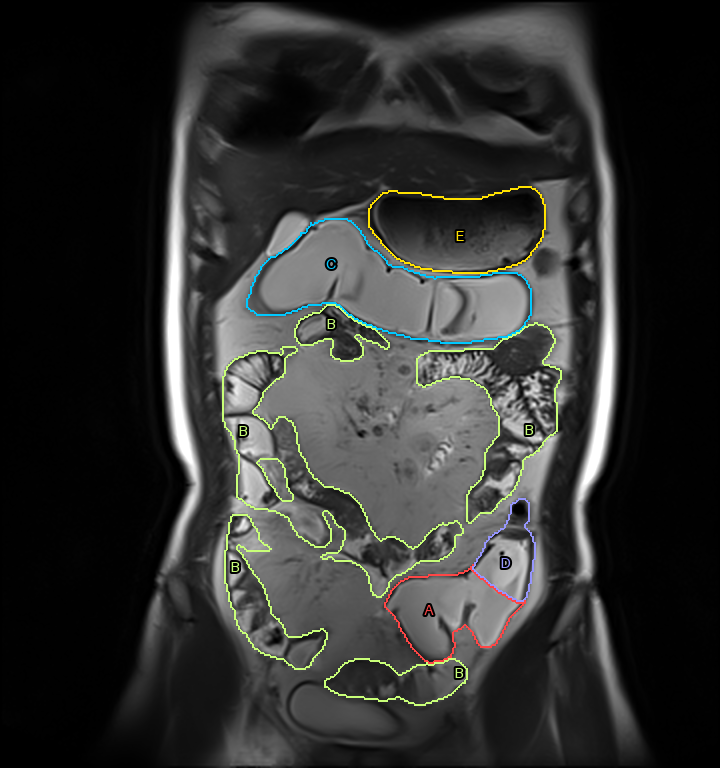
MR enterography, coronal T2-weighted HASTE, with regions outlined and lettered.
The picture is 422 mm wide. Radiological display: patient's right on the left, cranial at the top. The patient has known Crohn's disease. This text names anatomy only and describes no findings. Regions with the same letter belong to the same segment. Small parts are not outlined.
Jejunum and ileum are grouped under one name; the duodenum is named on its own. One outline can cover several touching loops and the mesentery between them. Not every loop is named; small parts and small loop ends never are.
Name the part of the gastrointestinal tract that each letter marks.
A: sigmoid colon
B: small intestine
C: transverse colon
D: descending colon
E: stomach